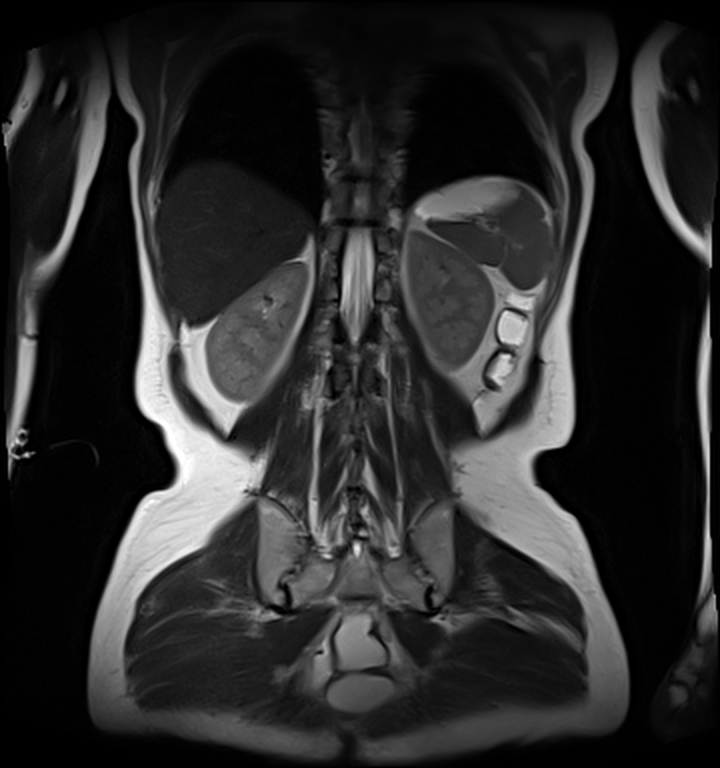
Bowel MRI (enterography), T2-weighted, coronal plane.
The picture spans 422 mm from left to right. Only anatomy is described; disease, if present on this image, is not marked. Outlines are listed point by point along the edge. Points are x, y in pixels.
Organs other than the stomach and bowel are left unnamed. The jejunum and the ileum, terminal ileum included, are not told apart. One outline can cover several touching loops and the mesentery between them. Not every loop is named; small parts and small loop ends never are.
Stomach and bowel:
- Stomach: outline 490,172 513,176 519,188 517,195 497,211 467,221 420,221 410,215 410,202 416,194 462,176
- Small intestine: outline 324,636 329,638 333,656 333,681 321,691 310,693 308,662 314,659 316,644
- Descending colon: outline 520,288 531,292 533,305 529,310 527,335 519,348 521,355 515,373 503,389 488,389 489,397 481,405 476,405 474,396 484,389 478,379 480,370 498,345 494,337 494,320 504,307 504,294
- Sigmoid colon: outline 354,610 371,612 377,629 367,635 336,633 334,624 343,618 344,614
- Rectum: outline 376,630 389,654 395,691 367,713 342,713 328,707 324,688 334,681 332,632 367,636